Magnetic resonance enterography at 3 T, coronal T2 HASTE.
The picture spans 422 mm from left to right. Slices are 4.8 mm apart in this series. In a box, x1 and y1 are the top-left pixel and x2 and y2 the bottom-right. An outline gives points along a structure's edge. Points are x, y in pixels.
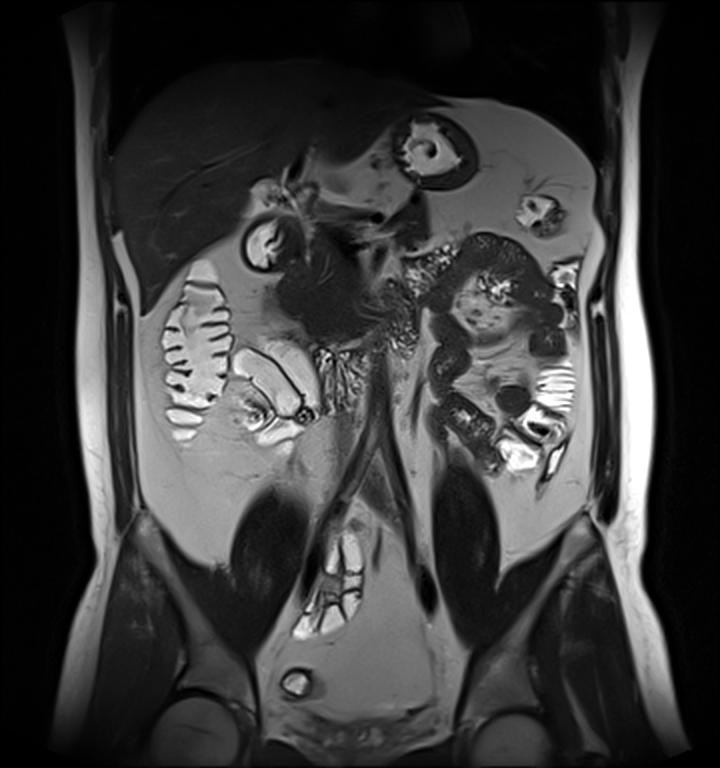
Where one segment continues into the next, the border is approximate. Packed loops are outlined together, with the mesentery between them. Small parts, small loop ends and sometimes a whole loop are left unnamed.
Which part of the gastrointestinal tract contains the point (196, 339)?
Ascending colon.
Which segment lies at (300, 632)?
Jejunum/ileum.
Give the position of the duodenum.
Outline 440,250 445,259 421,298 419,337 413,353 403,361 382,357 375,364 351,421 326,413 324,386 310,350 305,343 278,335 276,328 293,328 306,342 325,346 332,352 355,348 380,325 378,294 384,282 402,275 406,258; outline 300,232 301,241 303,242 303,257 293,267 290,267 289,269 280,269 278,271 288,261 290,254 294,251 294,248 300,239.
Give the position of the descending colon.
Box x1=516 y1=194 x2=567 y2=239; outline 568,434 569,443 559,464 559,469 547,482 545,493 538,499 536,497 536,480 542,473 544,462 550,450 557,446; outline 570,256 583,258 577,286 577,341 572,341 566,333 568,314 558,290 548,279 552,264.
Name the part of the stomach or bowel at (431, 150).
Stomach.
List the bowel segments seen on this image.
The slice passes through the stomach on both sides, the duodenum on both sides, the jejunum/ileum on both sides, the ascending colon on the right side, the descending colon on the left side and the sigmoid colon on the right side.